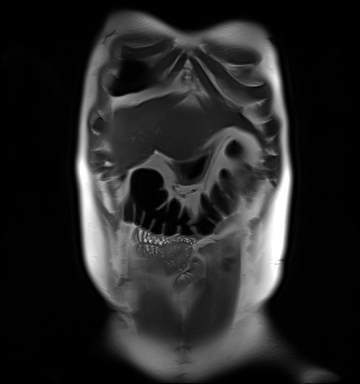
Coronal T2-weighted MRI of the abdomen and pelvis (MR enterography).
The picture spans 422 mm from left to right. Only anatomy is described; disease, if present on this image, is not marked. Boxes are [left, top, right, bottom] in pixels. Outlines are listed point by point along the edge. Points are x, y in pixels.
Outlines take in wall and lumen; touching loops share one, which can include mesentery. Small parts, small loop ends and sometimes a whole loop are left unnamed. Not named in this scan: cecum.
Stomach and bowel:
- Stomach: outline 215,142 216,147 203,177 193,184 180,184 173,169 174,164 197,157 209,145
- Small intestine: outline 137,227 148,230 153,234 168,237 179,234 200,238 193,245 190,257 197,257 204,263 206,260 199,253 199,248 209,243 222,243 223,252 221,257 225,261 209,267 206,274 198,284 192,282 182,290 178,291 174,288 176,273 166,275 161,272 150,272 143,268 142,259 136,253 136,243 132,235
- Transverse colon: outline 242,163 247,163 255,172 255,188 251,193 237,194 238,199 235,209 221,221 216,232 202,237 179,233 164,235 153,233 139,225 126,222 122,218 122,200 127,192 130,176 136,169 151,168 156,170 163,178 164,187 168,193 167,200 176,198 183,207 185,206 191,210 192,218 194,219 199,212 200,195 204,193 208,196 214,184 221,185 219,172 222,169 226,169 232,176 236,166; box [225, 139, 243, 159]